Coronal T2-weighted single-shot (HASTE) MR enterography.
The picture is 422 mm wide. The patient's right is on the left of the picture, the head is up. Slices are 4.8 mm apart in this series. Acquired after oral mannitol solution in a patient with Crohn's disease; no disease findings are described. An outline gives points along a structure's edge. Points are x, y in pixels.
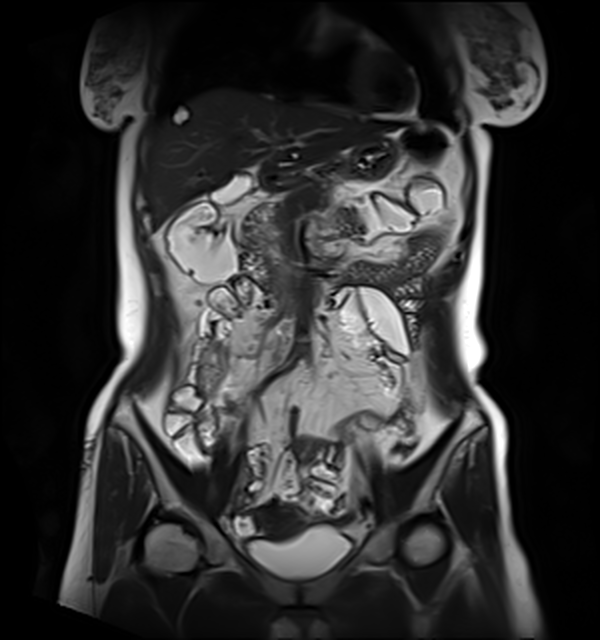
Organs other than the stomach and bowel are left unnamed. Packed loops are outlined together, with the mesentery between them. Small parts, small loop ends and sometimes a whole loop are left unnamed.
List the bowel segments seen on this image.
This slice shows the stomach, the duodenum to the left of the midline, the small intestine on both sides of the midline, the transverse colon on both sides of the midline and the sigmoid colon to the left of the midline.
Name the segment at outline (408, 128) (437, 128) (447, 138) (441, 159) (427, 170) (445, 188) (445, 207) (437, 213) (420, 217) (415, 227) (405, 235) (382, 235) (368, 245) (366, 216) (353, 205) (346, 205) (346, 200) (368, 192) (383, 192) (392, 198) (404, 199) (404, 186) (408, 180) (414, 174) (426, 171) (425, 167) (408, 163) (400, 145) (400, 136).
Transverse colon.
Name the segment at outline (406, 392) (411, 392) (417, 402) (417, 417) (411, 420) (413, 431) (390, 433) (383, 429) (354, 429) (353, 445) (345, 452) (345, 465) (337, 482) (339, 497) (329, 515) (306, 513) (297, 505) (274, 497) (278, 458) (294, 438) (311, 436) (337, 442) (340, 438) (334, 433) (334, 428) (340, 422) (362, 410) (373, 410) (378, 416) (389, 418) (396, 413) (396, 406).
Small intestine.
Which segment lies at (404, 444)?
Sigmoid colon.
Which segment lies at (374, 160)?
Stomach.
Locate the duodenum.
Outline (342, 206) (353, 208) (363, 224) (363, 233) (353, 241) (344, 239) (336, 231) (338, 224) (332, 219) (332, 214).